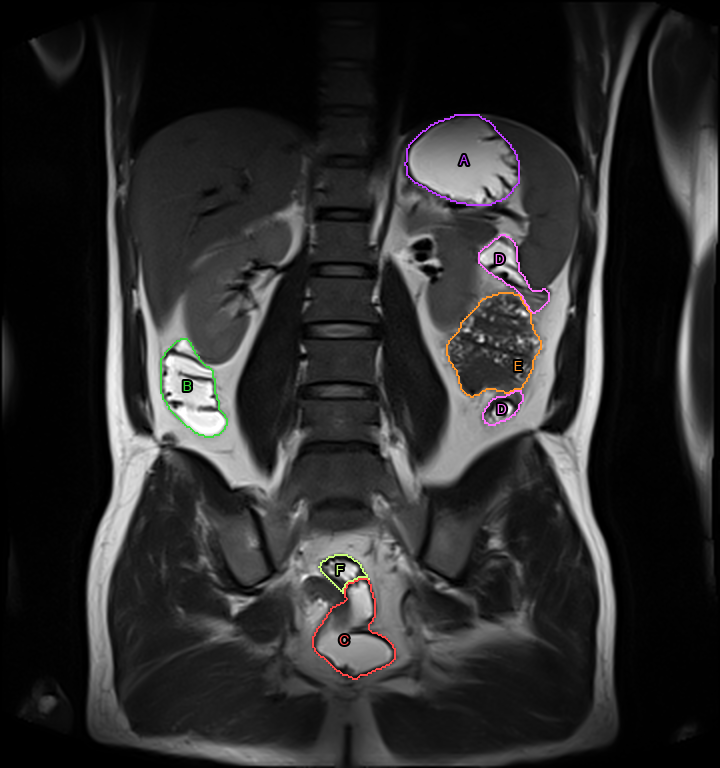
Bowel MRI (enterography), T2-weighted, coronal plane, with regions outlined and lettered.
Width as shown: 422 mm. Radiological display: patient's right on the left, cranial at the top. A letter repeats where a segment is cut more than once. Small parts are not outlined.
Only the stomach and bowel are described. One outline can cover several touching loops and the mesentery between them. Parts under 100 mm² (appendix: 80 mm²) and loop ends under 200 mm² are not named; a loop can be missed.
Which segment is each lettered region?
A: stomach
B: ascending colon
C: rectum
D: descending colon
E: jejunum/ileum
F: sigmoid colon